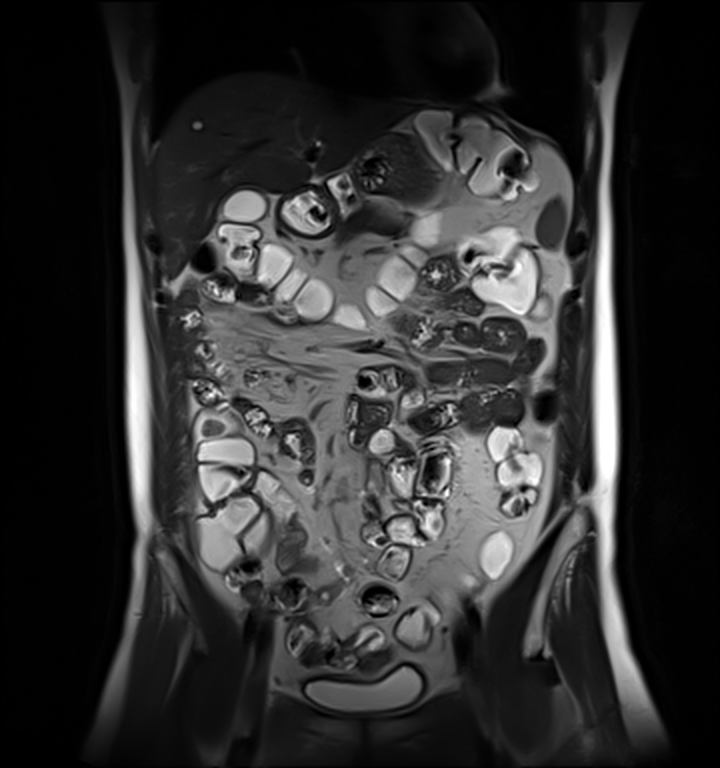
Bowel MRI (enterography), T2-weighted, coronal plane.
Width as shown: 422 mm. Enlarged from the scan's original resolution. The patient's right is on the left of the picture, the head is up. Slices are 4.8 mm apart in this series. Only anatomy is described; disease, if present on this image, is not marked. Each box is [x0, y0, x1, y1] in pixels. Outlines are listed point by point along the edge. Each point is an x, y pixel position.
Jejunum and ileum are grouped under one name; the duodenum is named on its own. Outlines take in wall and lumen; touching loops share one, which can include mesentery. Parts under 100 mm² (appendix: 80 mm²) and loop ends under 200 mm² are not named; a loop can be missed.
The slice passes through the stomach on both sides, the jejunum/ileum on both sides, the cecum on the right side, the ascending colon on the right side, the transverse colon on both sides, the descending colon on the left side and the sigmoid colon.
Stomach: outline 384,132 413,132 433,154 437,167 443,171 431,197 400,201 389,195 374,195 321,239 276,233 274,208 282,194 302,184 319,182 349,166.
The jejunum/ileum appears in 4 parts: outline 204,274 223,274 238,284 257,286 275,302 267,307 252,307 245,303 206,305 203,308 205,325 209,337 217,344 217,355 229,368 227,391 230,394 249,398 274,422 301,418 309,426 315,440 315,489 306,489 298,481 302,466 295,459 282,455 275,439 252,433 235,407 225,403 196,405 186,381 188,342 180,329 178,316 184,288; outline 256,464 271,470 281,480 295,500 297,517 307,532 305,555 311,558 313,565 297,575 312,590 317,590 338,579 334,571 338,562 343,562 351,570 351,581 343,586 333,601 314,601 303,613 322,632 333,632 338,636 349,636 366,622 379,626 385,632 393,653 375,673 342,675 300,665 284,647 288,627 286,616 276,611 267,599 250,601 226,589 222,581 224,572 244,558 259,558 264,554 265,583 271,586 280,579 274,565 274,516 257,495 240,491 252,479; outline 432,254 453,256 471,293 487,306 484,316 515,316 528,336 543,338 547,351 531,376 533,395 521,426 535,440 535,449 528,447 524,434 513,425 496,425 487,435 474,433 463,425 450,429 447,433 455,450 455,469 451,493 445,500 445,529 439,539 413,552 407,575 396,581 376,573 380,550 360,539 368,456 348,443 344,408 348,396 358,391 358,370 376,364 397,364 415,372 434,400 462,395 453,389 432,389 424,377 424,368 436,360 449,360 452,350 466,354 477,354 478,350 442,345 424,353 410,347 392,325 394,314 413,310 420,303 416,290, excluding the area inside outline 394,416 417,434 417,443 415,445 400,437 398,432 390,425 and outline 384,496 389,500 389,513 386,513 386,510 382,505 382,498; box [356, 582, 399, 619].
The cecum lies at outline 236,492 257,496 271,512 271,545 259,557 244,557 227,571 214,573 196,557 192,518 223,512 228,498.
The ascending colon lies at outline 214,404 225,404 239,412 245,433 257,450 257,463 247,485 227,498 223,511 194,515 196,446 192,420 198,408.
Transverse colon, 5 separate parts: outline 224,220 255,224 263,232 262,242 287,246 295,256 293,265 296,268 327,282 335,294 336,306 359,306 367,318 367,325 363,329 352,329 334,323 329,317 319,323 310,323 302,319 289,303 276,301 269,289 236,281 225,271 194,271 190,267 190,256 202,242 214,235 216,226; outline 402,248 409,248 416,256 425,258 417,272 417,285 391,313 374,317 366,309 364,292 374,281 376,268; box [408, 106, 539, 203]; box [414, 214, 439, 245]; outline 496,224 517,226 527,245 516,247 503,261 472,275 458,259 456,248 464,238.
The descending colon appears in 2 parts: outline 520,246 533,248 541,264 539,291 549,298 549,313 543,319 522,319 499,305 478,299 470,289 476,272 503,262; box [486, 426, 543, 519].
The sigmoid colon appears in 2 parts: box [392, 598, 443, 651]; outline 492,530 505,530 511,534 515,542 515,557 499,579 488,581 481,589 470,589 464,585 464,576 480,575 478,548.